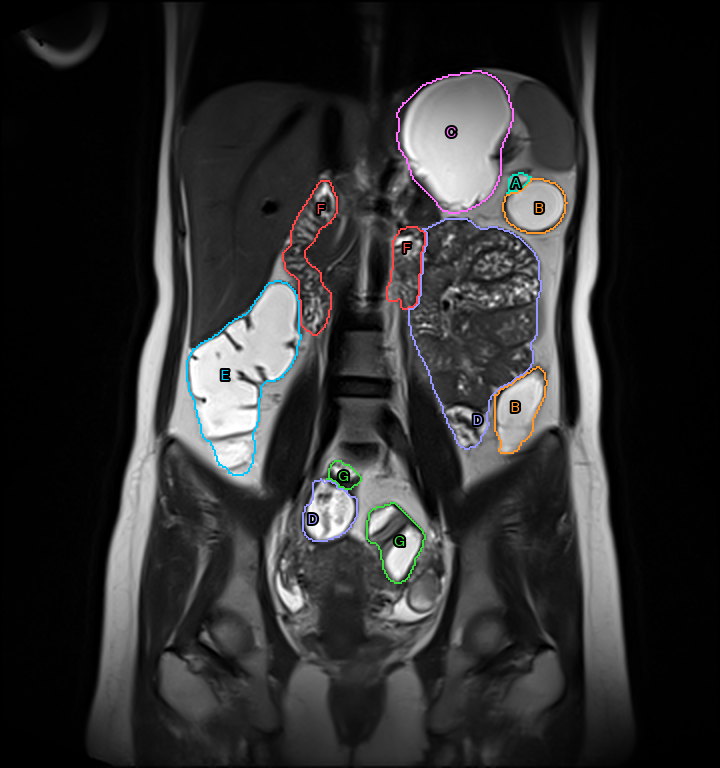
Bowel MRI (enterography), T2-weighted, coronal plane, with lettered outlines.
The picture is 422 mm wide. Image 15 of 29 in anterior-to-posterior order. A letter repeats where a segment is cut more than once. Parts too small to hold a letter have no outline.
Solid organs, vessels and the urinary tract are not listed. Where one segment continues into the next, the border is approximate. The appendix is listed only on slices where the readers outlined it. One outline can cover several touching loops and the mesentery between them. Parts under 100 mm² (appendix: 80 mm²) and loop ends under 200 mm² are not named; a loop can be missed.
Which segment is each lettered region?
A: transverse colon
B: descending colon
C: stomach
D: small intestine
E: ascending colon
F: duodenum
G: sigmoid colon